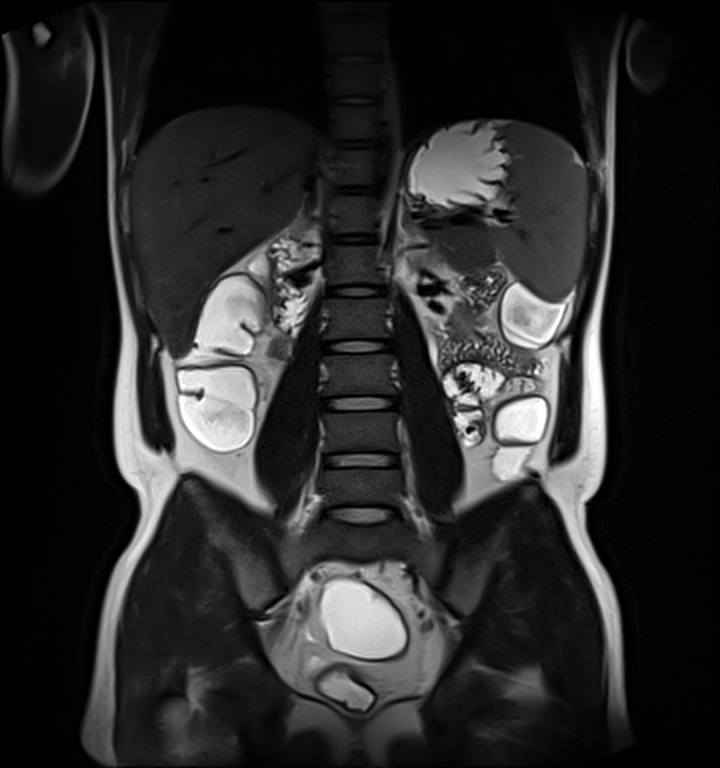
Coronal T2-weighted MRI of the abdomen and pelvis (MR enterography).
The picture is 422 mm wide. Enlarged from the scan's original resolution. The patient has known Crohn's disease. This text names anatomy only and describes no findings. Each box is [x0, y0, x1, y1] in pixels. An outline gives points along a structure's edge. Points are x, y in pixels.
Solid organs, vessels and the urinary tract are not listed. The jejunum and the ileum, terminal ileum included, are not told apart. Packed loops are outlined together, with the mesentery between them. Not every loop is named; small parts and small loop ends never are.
This slice shows the stomach to the left of the midline, the duodenum to the right of the midline, the small intestine to the left of the midline, the ascending colon to the right of the midline, the descending colon to the left of the midline, the sigmoid colon and the rectum.
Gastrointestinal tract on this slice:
- Stomach: box [404, 118, 513, 209]
- Duodenum: box [264, 234, 307, 339]
- Small intestine: outline 490,266 503,268 505,283 481,319 518,354 541,360 541,373 537,379 522,379 509,395 488,407 483,441 475,447 464,447 452,423 450,402 442,393 432,324 441,316 446,324 451,324 449,333 454,340 473,334 474,320 480,316 454,309 450,292 460,274 477,274
- Ascending colon: box [174, 254, 269, 453]
- Descending colon: box [490, 394, 549, 481]; box [498, 282, 567, 357]
- Sigmoid colon: outline 340,574 357,574 365,581 339,608 324,633 318,623 320,588 328,578
- Rectum: box [314, 662, 377, 715]; box [326, 582, 411, 663]